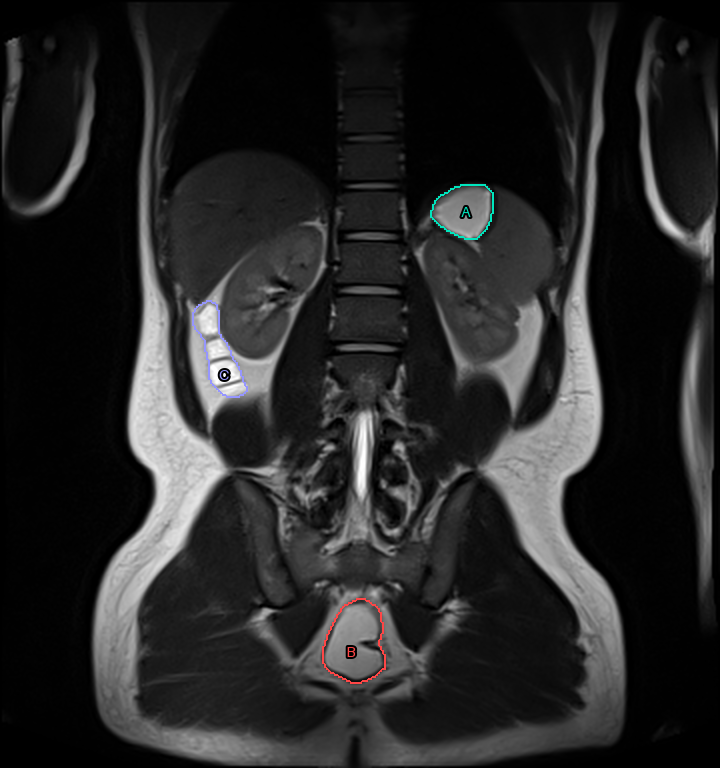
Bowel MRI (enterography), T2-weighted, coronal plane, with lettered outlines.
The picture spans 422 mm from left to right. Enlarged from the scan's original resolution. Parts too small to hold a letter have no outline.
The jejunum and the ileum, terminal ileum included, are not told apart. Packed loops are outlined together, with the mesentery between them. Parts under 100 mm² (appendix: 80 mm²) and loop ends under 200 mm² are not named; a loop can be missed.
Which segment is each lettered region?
A: stomach
B: rectum
C: ascending colon